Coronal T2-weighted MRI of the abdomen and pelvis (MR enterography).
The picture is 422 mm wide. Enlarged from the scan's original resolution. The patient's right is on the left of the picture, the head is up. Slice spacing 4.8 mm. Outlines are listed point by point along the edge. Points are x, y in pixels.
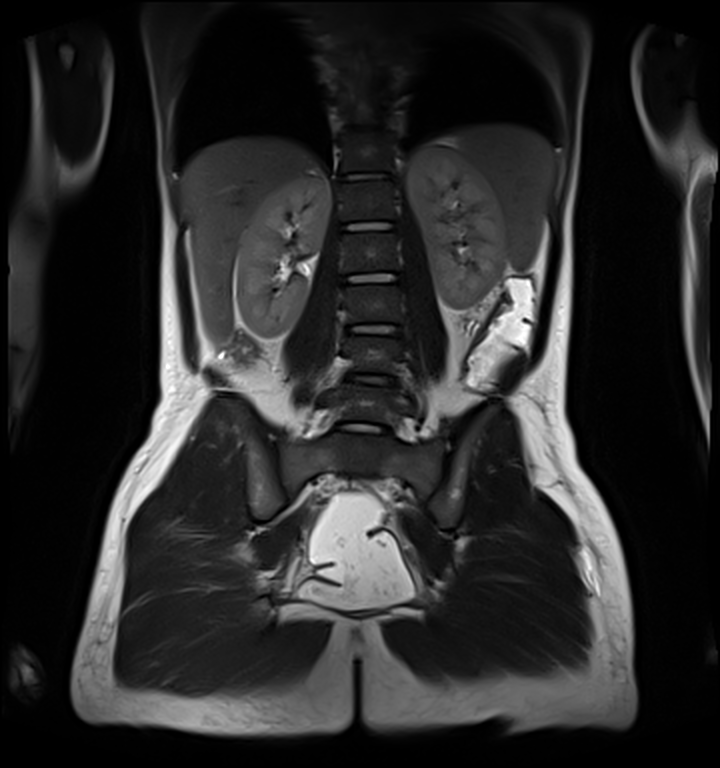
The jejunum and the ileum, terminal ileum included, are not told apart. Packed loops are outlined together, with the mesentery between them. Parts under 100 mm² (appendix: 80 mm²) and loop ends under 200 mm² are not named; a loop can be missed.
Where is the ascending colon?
Outline (238, 328) (245, 330) (257, 344) (257, 353) (247, 365) (238, 363) (228, 351).
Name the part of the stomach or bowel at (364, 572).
Rectum.
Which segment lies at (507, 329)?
Descending colon.
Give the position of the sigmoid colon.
Outline (340, 488) (369, 488) (379, 494) (389, 508) (387, 525) (339, 537) (310, 533) (320, 508).
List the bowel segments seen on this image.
The slice passes through the ascending colon on the patient's right, the descending colon on the patient's left, the sigmoid colon and the rectum.